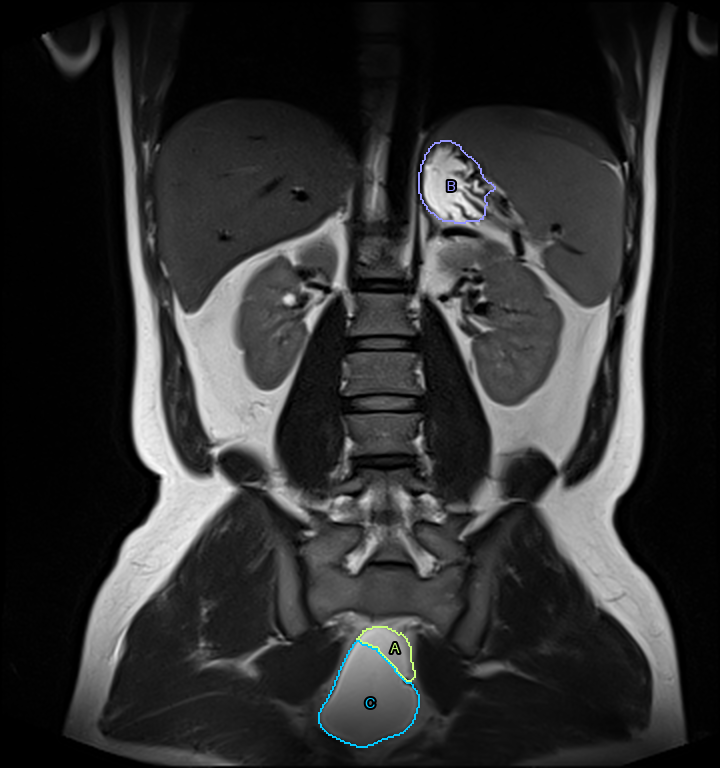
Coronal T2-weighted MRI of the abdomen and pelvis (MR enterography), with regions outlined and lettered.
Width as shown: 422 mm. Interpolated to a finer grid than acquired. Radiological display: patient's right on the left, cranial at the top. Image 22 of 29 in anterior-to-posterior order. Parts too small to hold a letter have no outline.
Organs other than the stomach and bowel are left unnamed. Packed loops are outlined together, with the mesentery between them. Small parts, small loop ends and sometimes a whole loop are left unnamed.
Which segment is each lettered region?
A: sigmoid colon
B: stomach
C: rectum